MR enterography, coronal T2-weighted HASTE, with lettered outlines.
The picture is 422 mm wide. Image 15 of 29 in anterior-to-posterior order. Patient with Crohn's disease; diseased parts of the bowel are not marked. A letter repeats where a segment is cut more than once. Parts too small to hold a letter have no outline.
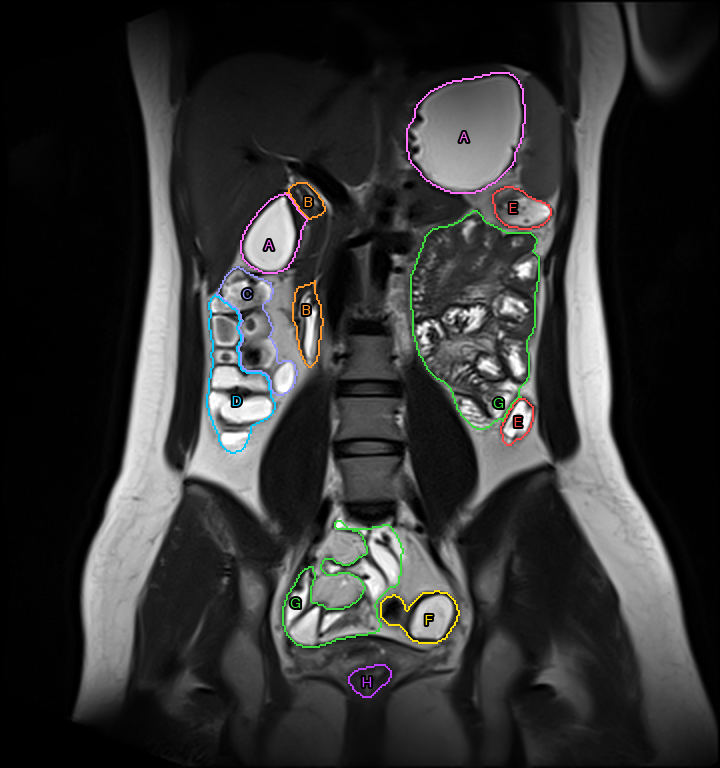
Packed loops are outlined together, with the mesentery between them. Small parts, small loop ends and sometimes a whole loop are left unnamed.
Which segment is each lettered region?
A: stomach
B: duodenum
C: transverse colon
D: ascending colon
E: descending colon
F: sigmoid colon
G: small intestine
H: rectum